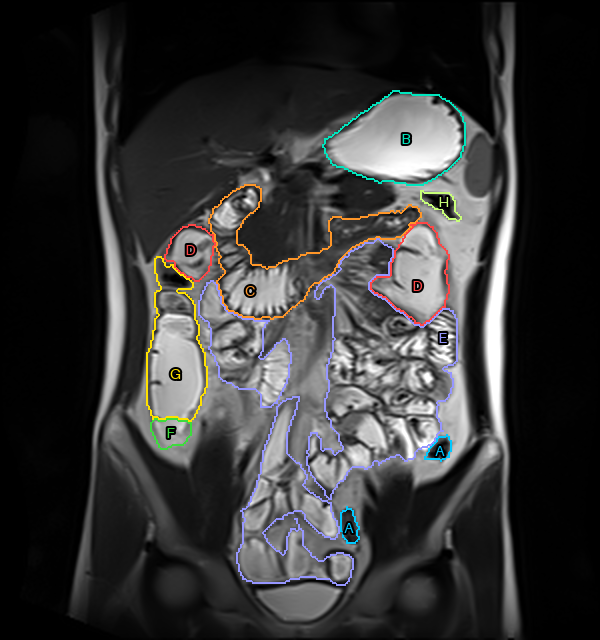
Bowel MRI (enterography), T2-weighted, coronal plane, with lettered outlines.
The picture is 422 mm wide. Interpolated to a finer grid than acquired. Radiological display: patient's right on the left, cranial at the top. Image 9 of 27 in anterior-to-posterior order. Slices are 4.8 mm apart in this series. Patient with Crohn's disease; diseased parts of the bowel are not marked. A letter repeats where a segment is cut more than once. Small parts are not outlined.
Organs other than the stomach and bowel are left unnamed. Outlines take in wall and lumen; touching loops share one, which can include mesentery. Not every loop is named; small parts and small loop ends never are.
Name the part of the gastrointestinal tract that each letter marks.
A: sigmoid colon
B: stomach
C: duodenum
D: transverse colon
E: small intestine (jejunum and ileum)
F: cecum
G: ascending colon
H: descending colon